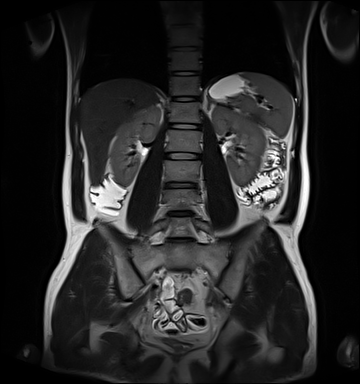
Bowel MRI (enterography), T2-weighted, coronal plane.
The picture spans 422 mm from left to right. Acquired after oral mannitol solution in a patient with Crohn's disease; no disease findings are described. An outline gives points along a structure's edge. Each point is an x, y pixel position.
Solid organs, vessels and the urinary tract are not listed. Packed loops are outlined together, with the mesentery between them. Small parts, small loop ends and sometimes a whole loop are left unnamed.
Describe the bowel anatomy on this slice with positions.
The stomach lies at outline 234,73 241,75 248,81 252,90 251,93 241,94 225,100 215,100 208,95 208,88 213,83 226,75.
Jejunum/ileum, 2 separate parts: outline 166,276 170,276 174,281 177,304 185,313 202,316 206,321 204,329 201,331 178,331 174,334 168,334 152,326 153,299 158,294 162,281; outline 268,149 276,149 280,154 279,165 283,171 283,178 282,183 278,184 278,194 274,199 264,202 261,206 253,204 246,206 237,197 237,190 248,183 262,168.
Ascending colon: outline 107,173 111,173 113,180 127,190 122,201 122,206 115,216 104,215 98,212 90,202 88,195 90,185 97,185.
Descending colon, 2 separate parts: outline 281,183 283,184 283,192 279,202 271,209 262,210 261,207 265,203 274,200 279,194 279,184; outline 270,132 274,134 286,144 285,169 283,169 281,166 282,155 280,151 276,147 269,145 268,136.
The rectum lies in 2 separate regions: outline 162,338 170,338 186,342 191,344 192,347 186,351 176,352 170,346 162,341; outline 185,288 192,292 192,298 189,304 181,306 177,302 177,294.